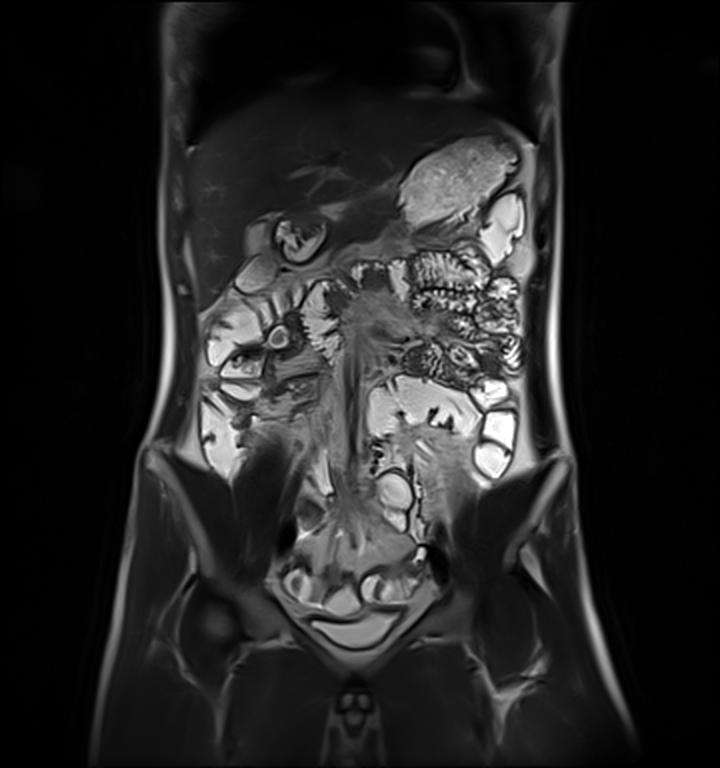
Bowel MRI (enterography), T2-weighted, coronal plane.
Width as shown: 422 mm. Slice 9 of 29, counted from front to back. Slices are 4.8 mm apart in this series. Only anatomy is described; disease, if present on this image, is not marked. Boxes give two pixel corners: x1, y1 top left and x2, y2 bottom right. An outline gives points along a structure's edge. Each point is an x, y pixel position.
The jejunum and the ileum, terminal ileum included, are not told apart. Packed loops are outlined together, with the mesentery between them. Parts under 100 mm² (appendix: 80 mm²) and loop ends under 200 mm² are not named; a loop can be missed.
This slice shows the stomach on both sides of the midline, the small intestine (jejunum and ileum) on both sides of the midline, the cecum on the patient's right, the ascending colon on the patient's right, the transverse colon on both sides of the midline, the descending colon on the patient's left and the sigmoid colon.
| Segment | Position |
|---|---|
| stomach | box x1=270 y1=212 x2=331 y2=265; box x1=394 y1=132 x2=521 y2=233 |
| small intestine (jejunum and ileum) | box x1=232 y1=404 x2=267 y2=449; outline 456,238 473,238 492,268 507,268 519,282 517,309 523,367 509,382 511,397 488,409 482,419 461,387 404,373 398,363 400,356 420,338 434,335 436,318 431,313 416,315 387,289 364,289 341,308 339,331 343,347 335,363 326,363 306,347 295,357 275,364 278,380 292,376 305,380 307,385 301,393 284,393 275,399 262,395 266,338 300,305 308,282 339,276 362,258 387,262 394,256 407,256 424,246 443,246; outline 412,546 429,546 431,557 423,566 419,587 403,609 366,607 357,617 334,619 323,611 304,607 280,587 280,574 294,554 305,554 316,574 328,564 335,564 361,576 372,566 397,564; box x1=296 y1=498 x2=323 y2=539; box x1=308 y1=452 x2=335 y2=503; outline 382,470 403,472 409,478 409,537 392,529 383,519 363,527 356,525 358,516 382,507 374,483 374,478 379,478 |
| cecum | box x1=198 y1=422 x2=243 y2=473 |
| ascending colon | outline 246,346 259,346 265,352 259,374 263,385 257,399 247,405 234,405 229,423 196,421 200,384 217,380 224,358; outline 258,252 269,252 277,260 281,268 277,281 281,285 237,305 224,305 204,327 206,318 234,289 232,282 236,274 |
| transverse colon | outline 294,282 305,286 303,299 265,332 261,347 246,345 224,357 217,369 208,365 204,357 204,328 224,306 237,306; outline 516,186 521,186 525,192 525,233 515,244 513,253 501,265 492,267 476,241 476,230 488,204 |
| descending colon | outline 508,398 517,400 515,453 472,455 486,412 |
| sigmoid colon | outline 398,374 419,376 461,388 477,408 483,422 479,424 477,435 467,443 454,441 445,429 432,427 429,421 402,427 393,440 406,460 416,451 418,438 425,440 433,450 433,457 421,474 419,504 421,515 429,524 427,545 414,545 410,539 410,512 416,490 406,474 412,473 412,466 408,463 401,471 382,469 379,477 374,477 370,471 376,458 370,451 372,442 364,431 368,392 378,382 393,380; box x1=472 y1=454 x2=515 y2=487 |